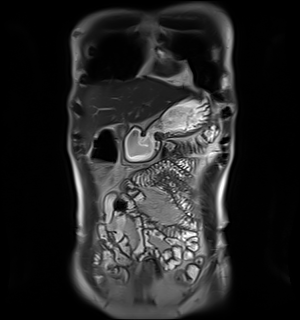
Coronal T2-weighted MRI of the abdomen and pelvis (MR enterography).
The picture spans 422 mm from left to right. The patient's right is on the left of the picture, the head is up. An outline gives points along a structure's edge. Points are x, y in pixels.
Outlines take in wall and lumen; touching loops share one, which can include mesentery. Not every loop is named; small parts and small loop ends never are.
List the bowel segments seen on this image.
Seen on this image: the stomach on both sides, the small intestine (jejunum and ileum) on both sides, the transverse colon on both sides and the sigmoid colon on the left side.
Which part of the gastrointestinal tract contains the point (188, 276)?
Sigmoid colon.
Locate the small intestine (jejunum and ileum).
Outline 173,155 197,158 199,160 196,167 191,172 194,176 194,183 191,187 195,192 195,197 192,198 191,200 195,205 197,212 196,219 198,221 197,235 199,239 199,248 195,252 192,259 183,260 178,266 171,270 164,270 155,261 135,261 136,265 133,269 128,270 129,278 125,283 118,282 103,268 103,265 101,264 99,268 102,271 105,278 102,284 97,282 93,277 92,261 94,252 98,246 99,237 97,225 102,221 101,217 103,214 104,196 112,190 118,191 119,183 133,171 146,168 160,160 162,157 169,157, excluding the area inside outline 140,187 156,187 162,191 166,196 167,201 182,212 177,218 176,222 166,225 159,224 149,215 140,211 138,205 146,198 146,195 140,189, outline 128,218 132,221 138,237 138,240 135,243 131,243 129,237 122,230, outline 113,219 114,219 117,224 116,227 113,230 109,230 107,228 107,224 109,224 and outline 151,237 155,238 160,241 163,241 170,246 165,248 162,251 160,251 160,250 150,241.
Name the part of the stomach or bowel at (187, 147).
Transverse colon.
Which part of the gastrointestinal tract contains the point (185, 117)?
Stomach.